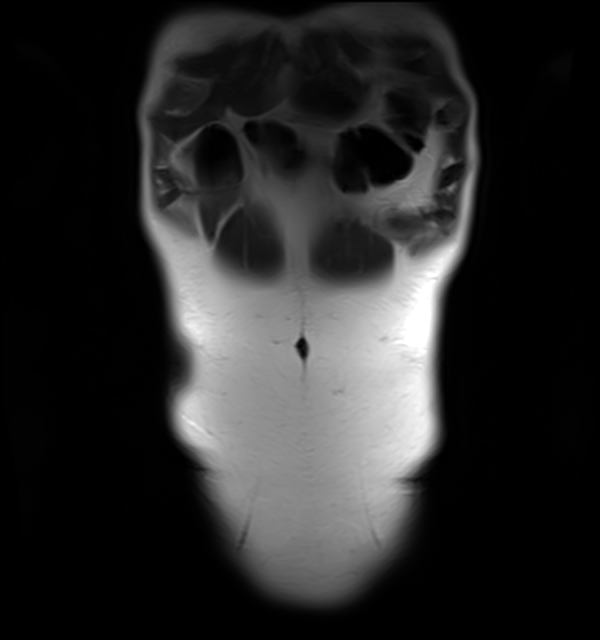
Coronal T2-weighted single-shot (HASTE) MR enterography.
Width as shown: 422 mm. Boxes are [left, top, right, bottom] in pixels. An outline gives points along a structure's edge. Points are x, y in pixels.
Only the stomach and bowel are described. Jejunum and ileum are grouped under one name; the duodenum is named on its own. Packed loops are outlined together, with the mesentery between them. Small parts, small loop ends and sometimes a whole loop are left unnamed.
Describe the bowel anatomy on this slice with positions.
The slice passes through the transverse colon on both sides.
Transverse colon, 3 separate parts: box [182, 124, 241, 187]; box [242, 120, 309, 173]; box [332, 80, 431, 193].